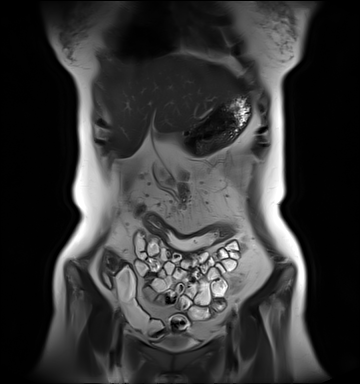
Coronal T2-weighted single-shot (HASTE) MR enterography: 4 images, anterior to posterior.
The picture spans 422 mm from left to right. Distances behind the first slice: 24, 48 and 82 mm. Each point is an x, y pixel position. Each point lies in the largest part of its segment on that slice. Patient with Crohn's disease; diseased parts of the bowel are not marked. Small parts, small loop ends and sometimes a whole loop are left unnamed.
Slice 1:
Stomach (222, 126), small bowel (220, 293), cecum (106, 280), ascending colon (111, 262), transverse colon (212, 235).
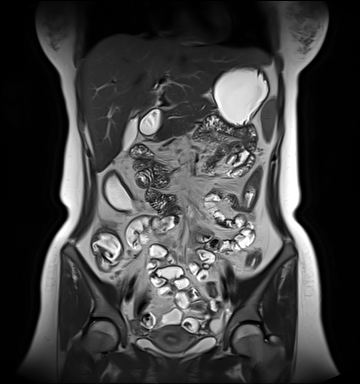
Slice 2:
Stomach (238, 93), duodenum (151, 122), small bowel (186, 282), cecum (104, 264), ascending colon (105, 242), transverse colon (114, 191), sigmoid colon (141, 302).
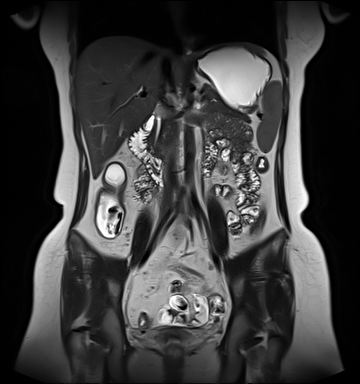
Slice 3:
Stomach (239, 74), duodenum (137, 142), small bowel (241, 195), ascending colon (110, 211), transverse colon (114, 177), descending colon (262, 165), sigmoid colon (187, 273), rectum (172, 349).
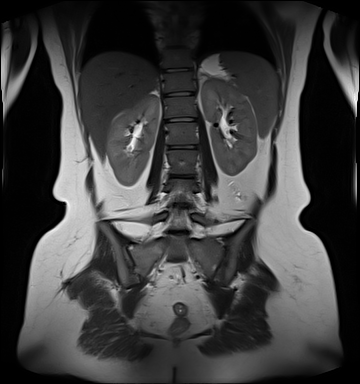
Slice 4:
Stomach (210, 66), rectum (180, 325).
Course from stomach to rectum: stomach (slices 1, 2, 3 and 4); duodenum (slices 2 and 3); small bowel (slices 1, 2 and 3); cecum (slices 1 and 2); ascending colon (slices 1, 2 and 3); transverse colon (slices 1, 2 and 3); descending colon (slice 3); sigmoid colon (slices 2 and 3); rectum (slices 3 and 4).